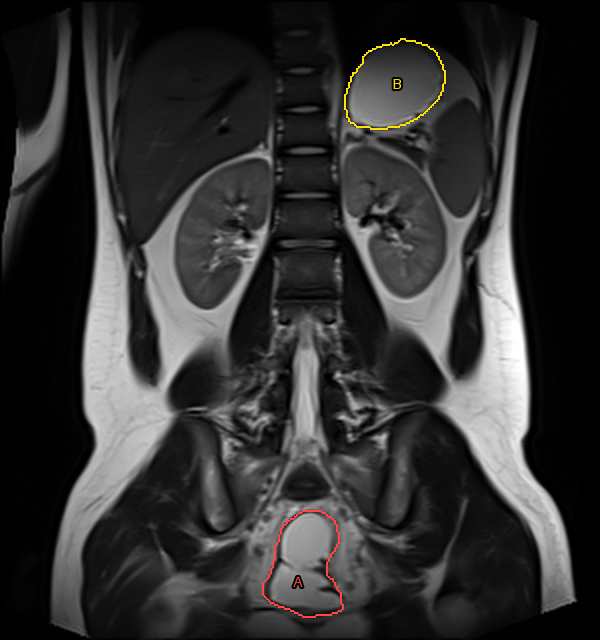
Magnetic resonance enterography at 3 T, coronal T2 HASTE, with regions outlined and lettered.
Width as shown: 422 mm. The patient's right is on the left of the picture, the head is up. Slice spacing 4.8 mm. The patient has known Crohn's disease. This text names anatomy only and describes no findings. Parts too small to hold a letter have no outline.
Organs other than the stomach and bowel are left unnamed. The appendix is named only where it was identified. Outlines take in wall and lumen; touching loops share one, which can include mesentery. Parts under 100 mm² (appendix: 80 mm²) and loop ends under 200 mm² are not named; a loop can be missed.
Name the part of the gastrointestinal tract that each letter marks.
A: rectum
B: stomach